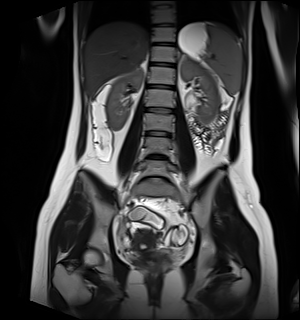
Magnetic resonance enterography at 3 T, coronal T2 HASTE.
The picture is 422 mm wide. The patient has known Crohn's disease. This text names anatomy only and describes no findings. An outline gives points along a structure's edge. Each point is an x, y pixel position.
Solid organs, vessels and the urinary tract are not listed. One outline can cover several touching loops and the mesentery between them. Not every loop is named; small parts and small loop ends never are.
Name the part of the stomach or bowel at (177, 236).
Sigmoid colon.
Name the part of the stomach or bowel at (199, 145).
Jejunum/ileum.
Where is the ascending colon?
Outline 106,84 110,84 111,86 105,100 105,112 107,117 107,125 113,133 113,152 107,162 101,163 96,156 93,146 90,105 92,100.
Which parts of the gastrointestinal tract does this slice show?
Seen on this image: the stomach on the left side, the jejunum/ileum on both sides, the ascending colon on the right side, the descending colon on the left side and the sigmoid colon on both sides.